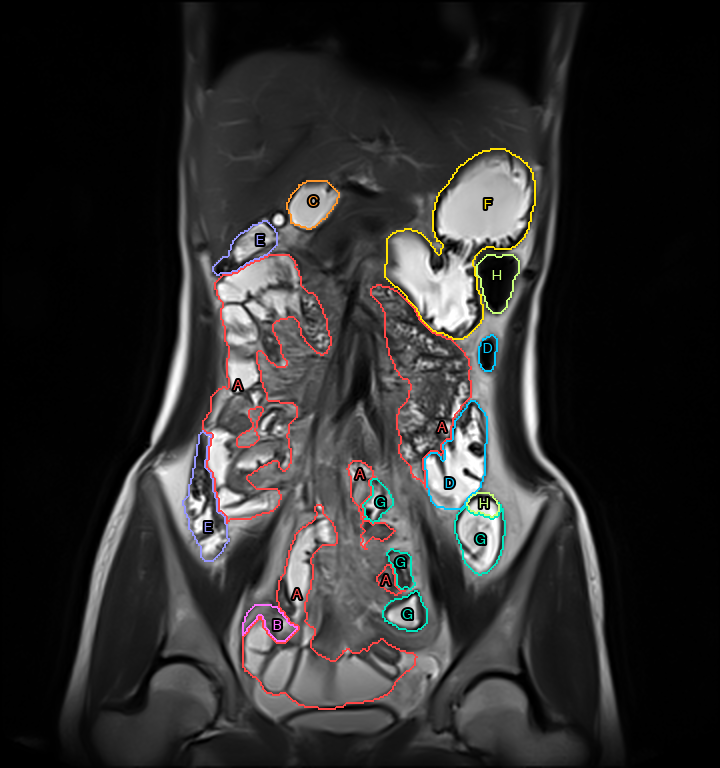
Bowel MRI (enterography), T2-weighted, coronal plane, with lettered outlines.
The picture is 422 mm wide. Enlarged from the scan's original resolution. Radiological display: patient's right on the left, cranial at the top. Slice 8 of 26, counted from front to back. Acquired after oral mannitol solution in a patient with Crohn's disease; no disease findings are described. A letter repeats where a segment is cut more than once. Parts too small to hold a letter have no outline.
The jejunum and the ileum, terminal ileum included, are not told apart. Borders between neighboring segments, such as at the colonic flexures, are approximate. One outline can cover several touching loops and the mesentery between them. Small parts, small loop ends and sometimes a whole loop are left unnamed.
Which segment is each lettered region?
A: small intestine (jejunum and ileum)
B: cecum
C: duodenum
D: transverse colon
E: ascending colon
F: stomach
G: sigmoid colon
H: descending colon